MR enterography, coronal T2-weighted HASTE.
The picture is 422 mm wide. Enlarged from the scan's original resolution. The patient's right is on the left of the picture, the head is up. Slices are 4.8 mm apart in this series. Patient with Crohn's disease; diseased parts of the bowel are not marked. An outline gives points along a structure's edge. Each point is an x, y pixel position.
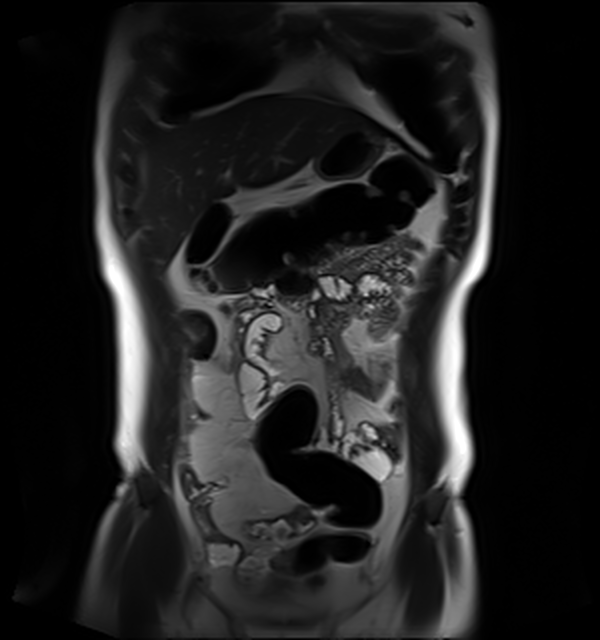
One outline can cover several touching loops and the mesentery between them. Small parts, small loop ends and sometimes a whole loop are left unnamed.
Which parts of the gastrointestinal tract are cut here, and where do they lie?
The stomach is seen at outline (372, 122) (389, 130) (385, 151) (377, 161) (361, 177) (324, 181) (314, 169) (316, 158) (342, 130) (367, 126).
The small intestine lies in 5 separate regions: outline (184, 462) (195, 470) (200, 482) (215, 482) (220, 478) (227, 480) (227, 487) (213, 496) (209, 508) (213, 523) (224, 536) (237, 540) (246, 552) (253, 552) (268, 544) (275, 544) (284, 550) (295, 548) (295, 569) (299, 573) (274, 571) (259, 583) (242, 585) (236, 581) (231, 567) (210, 567) (206, 561) (204, 540) (180, 489) (178, 468); outline (184, 310) (207, 312) (217, 328) (217, 343) (213, 355) (207, 361) (196, 361) (188, 357) (188, 340) (180, 323) (180, 314); outline (192, 400) (202, 410) (209, 412) (211, 419) (198, 423) (191, 431) (186, 431) (186, 406); outline (396, 234) (407, 234) (423, 244) (423, 249) (415, 252) (411, 268) (415, 281) (397, 300) (399, 317) (383, 341) (374, 341) (368, 333) (366, 320) (357, 317) (351, 318) (351, 323) (341, 334) (353, 363) (370, 380) (385, 378) (383, 395) (377, 401) (370, 401) (355, 391) (346, 391) (341, 396) (341, 411) (347, 427) (353, 428) (362, 420) (374, 424) (395, 420) (401, 428) (401, 459) (393, 473) (383, 483) (378, 483) (353, 459) (314, 449) (312, 445) (316, 432) (326, 425) (330, 415) (328, 392) (334, 378) (321, 357) (308, 353) (312, 328) (306, 312) (288, 309) (279, 303) (275, 306) (275, 311) (283, 318) (283, 329) (269, 336) (265, 355) (287, 389) (257, 421) (250, 421) (242, 411) (234, 374) (224, 369) (224, 364) (232, 357) (230, 342) (234, 337) (234, 314) (224, 315) (218, 306) (268, 284) (275, 284) (288, 296) (297, 296) (314, 287) (316, 276) (312, 270) (338, 248) (371, 248) (387, 242); outline (298, 506) (307, 508) (317, 520) (305, 533) (275, 541) (260, 541) (246, 537) (242, 531) (242, 524) (246, 520) (285, 516).
Transverse colon: outline (392, 154) (407, 154) (427, 170) (435, 182) (435, 195) (419, 208) (415, 219) (405, 229) (379, 243) (338, 247) (315, 265) (286, 269) (271, 283) (252, 287) (245, 293) (208, 295) (194, 289) (186, 279) (182, 269) (182, 246) (206, 206) (216, 202) (231, 204) (233, 221) (223, 238) (225, 242) (258, 210) (291, 206) (322, 188) (344, 182) (365, 182) (370, 172).
The sigmoid colon occupies outline (294, 386) (309, 388) (317, 400) (315, 431) (311, 441) (301, 449) (349, 458) (367, 470) (381, 488) (383, 511) (373, 527) (350, 529) (330, 525) (326, 514) (332, 509) (331, 505) (316, 509) (268, 477) (258, 451) (260, 424) (280, 394).